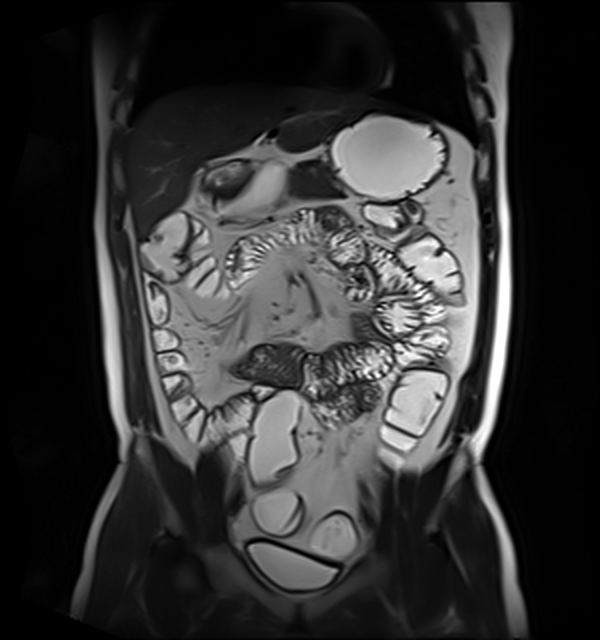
Bowel MRI (enterography), T2-weighted, coronal plane.
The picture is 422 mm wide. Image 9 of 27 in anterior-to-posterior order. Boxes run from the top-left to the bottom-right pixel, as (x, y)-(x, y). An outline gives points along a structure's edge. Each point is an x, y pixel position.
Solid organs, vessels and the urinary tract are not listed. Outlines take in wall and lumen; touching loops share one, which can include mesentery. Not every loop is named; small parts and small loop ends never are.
This slice shows the stomach on both sides of the midline, the duodenum to the right of the midline, the small bowel on both sides of the midline, the ascending colon to the right of the midline, the transverse colon on both sides of the midline, the descending colon to the left of the midline and the sigmoid colon on both sides of the midline.
The stomach lies in 2 separate regions: outline (256, 158) (262, 162) (275, 160) (287, 168) (287, 181) (281, 195) (269, 207) (249, 217) (218, 217) (210, 209) (210, 200) (200, 191) (200, 184) (203, 182) (214, 188) (233, 186) (246, 175) (250, 162); box (326, 110)-(449, 203).
The duodenum is seen at outline (232, 158) (249, 160) (245, 175) (237, 183) (214, 187) (202, 181) (208, 168).
The small bowel lies at outline (326, 204) (341, 206) (359, 226) (366, 240) (393, 250) (397, 261) (445, 304) (445, 325) (451, 336) (449, 351) (431, 367) (410, 367) (402, 371) (395, 383) (385, 386) (381, 401) (371, 413) (364, 413) (337, 431) (322, 427) (312, 415) (308, 402) (297, 391) (282, 387) (255, 408) (249, 426) (245, 463) (236, 463) (219, 445) (209, 449) (198, 447) (178, 429) (162, 395) (162, 378) (156, 365) (152, 332) (167, 328) (181, 336) (179, 349) (185, 358) (183, 375) (191, 384) (191, 393) (204, 414) (209, 414) (232, 394) (250, 387) (249, 381) (236, 379) (228, 368) (256, 344) (291, 342) (308, 352) (323, 352) (332, 344) (353, 342) (356, 338) (352, 316) (369, 314) (372, 304) (356, 303) (344, 297) (344, 276) (328, 261) (323, 243) (300, 243) (272, 251) (259, 271) (239, 289) (232, 289) (222, 273) (224, 256) (240, 236) (265, 232) (277, 226) (296, 208) (317, 208).
The ascending colon lies at outline (144, 242) (155, 242) (174, 254) (187, 256) (193, 262) (191, 271) (185, 274) (187, 277) (181, 283) (163, 284) (169, 298) (169, 317) (163, 325) (156, 325) (151, 329) (144, 311) (142, 268) (138, 251).
The transverse colon appears in 2 parts: outline (176, 212) (187, 212) (195, 216) (209, 230) (211, 239) (207, 249) (215, 256) (225, 283) (233, 290) (227, 299) (200, 297) (184, 283) (188, 277) (186, 274) (189, 276) (194, 269) (194, 260) (187, 255) (174, 253) (155, 241) (148, 241) (150, 232) (159, 228) (166, 216); outline (408, 198) (417, 200) (423, 206) (423, 223) (427, 229) (399, 245) (378, 237) (374, 228) (360, 213) (360, 206) (368, 200) (389, 204).
The descending colon appears in 2 parts: outline (410, 368) (439, 368) (449, 374) (451, 383) (431, 427) (419, 438) (415, 449) (401, 454) (401, 469) (392, 469) (374, 455) (374, 448) (382, 441) (378, 426) (384, 423) (382, 410) (388, 392) (400, 374); outline (424, 230) (435, 234) (457, 258) (463, 274) (463, 305) (448, 305) (442, 301) (398, 261) (396, 246).
The sigmoid colon lies in 2 separate regions: box (246, 388)-(305, 537); box (308, 510)-(359, 561).